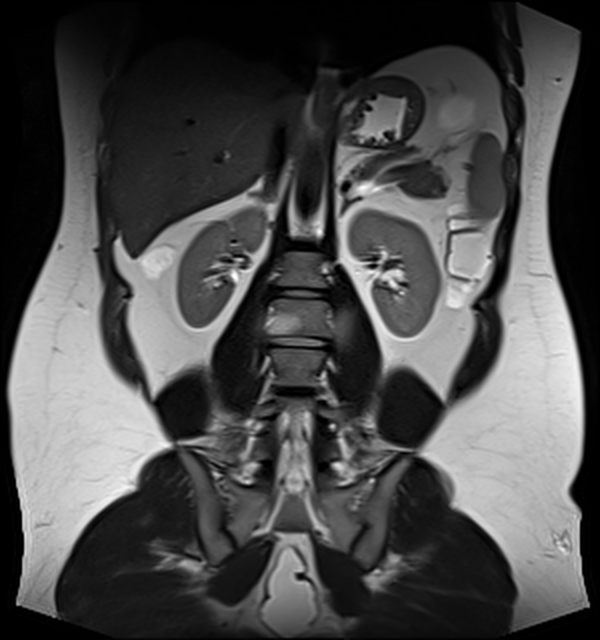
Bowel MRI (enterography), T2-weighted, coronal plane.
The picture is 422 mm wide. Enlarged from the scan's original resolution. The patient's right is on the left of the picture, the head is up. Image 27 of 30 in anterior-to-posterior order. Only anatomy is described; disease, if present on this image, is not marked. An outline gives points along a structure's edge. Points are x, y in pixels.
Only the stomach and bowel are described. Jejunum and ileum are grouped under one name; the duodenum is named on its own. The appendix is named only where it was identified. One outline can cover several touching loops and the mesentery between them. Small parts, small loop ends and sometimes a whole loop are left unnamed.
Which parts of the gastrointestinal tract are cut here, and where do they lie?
Seen on this image: the stomach to the left of the midline, the ascending colon to the right of the midline, the descending colon to the left of the midline and the rectum.
The stomach is seen at outline (390, 74) (405, 76) (421, 88) (425, 96) (425, 117) (419, 129) (407, 141) (387, 149) (348, 145) (344, 139) (344, 118) (352, 111) (370, 80).
The ascending colon is seen at outline (162, 242) (175, 246) (175, 259) (159, 279) (148, 279) (140, 269) (140, 258) (152, 246).
The descending colon appears in 2 parts: outline (448, 96) (463, 98) (473, 106) (473, 123) (467, 133) (448, 133) (436, 123) (436, 108) (440, 100); outline (456, 200) (463, 200) (469, 213) (483, 222) (491, 238) (493, 261) (487, 275) (469, 294) (463, 307) (450, 309) (444, 303) (448, 281) (444, 269) (446, 208).
The rectum lies at outline (286, 546) (295, 546) (303, 554) (307, 575) (315, 584) (319, 604) (315, 623) (299, 639) (280, 639) (258, 619) (266, 576) (278, 552).